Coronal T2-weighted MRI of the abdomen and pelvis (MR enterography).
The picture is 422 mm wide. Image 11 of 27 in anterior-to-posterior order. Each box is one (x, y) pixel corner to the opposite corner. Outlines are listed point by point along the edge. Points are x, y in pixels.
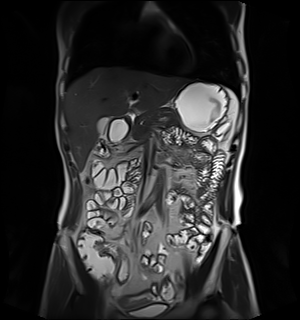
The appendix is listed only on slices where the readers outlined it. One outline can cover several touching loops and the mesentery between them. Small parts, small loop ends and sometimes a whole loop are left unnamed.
The stomach lies in 2 separate regions: box (107, 116) to (130, 144); box (173, 81) to (229, 132).
Duodenum, 3 separate parts: outline 127,112 131,112 135,115 134,119 131,122 124,116 125,113; outline 138,159 140,160 140,162 141,163 141,164 140,165 141,166 140,170 134,167 136,165 135,163 138,160; outline 172,125 177,126 181,129 180,140 176,140 174,144 168,145 171,149 171,154 165,158 162,163 157,163 158,155 164,150 161,147 163,145 159,140 160,131.
The small intestine (jejunum and ileum) lies in 5 separate regions: outline 133,167 141,172 142,177 134,195 135,204 132,215 128,218 124,218 118,209 112,207 110,208 105,204 98,206 100,208 104,208 108,211 110,210 116,213 118,217 113,227 105,226 102,230 104,232 104,239 117,246 124,253 128,262 128,277 126,281 120,286 117,282 117,279 113,276 117,269 116,259 108,251 101,250 99,252 95,248 94,249 96,243 101,243 104,239 98,232 87,227 87,210 85,203 87,200 91,199 97,191 111,191 114,188 118,187 125,178 125,173; outline 153,282 156,282 159,287 161,295 160,301 153,302 138,309 124,309 117,304 117,299 121,295 149,288; outline 159,243 163,244 168,253 163,264 163,272 161,273 153,271 148,266 143,265 140,261 140,258 145,250 149,250 156,256; box (141, 220) to (153, 245); outline 182,129 200,137 208,135 214,140 217,147 225,153 223,177 216,192 216,197 213,201 212,224 210,227 211,239 207,239 194,250 189,250 184,246 170,245 165,239 166,234 177,233 185,227 179,221 179,210 182,203 181,200 178,197 171,204 167,204 165,202 166,193 175,184 180,184 187,193 198,204 200,203 196,197 196,191 198,188 196,183 197,170 189,162 191,150 185,145 178,146 175,144 176,141 181,140.
The cecum lies at box (79, 248) to (116, 279).
The ascending colon occupies outline 86,227 93,232 98,233 102,237 103,240 101,242 97,241 91,248 78,250 75,245 75,241 78,234 84,230.
The transverse colon lies in 2 separate regions: outline 100,139 103,139 104,143 109,148 109,156 107,158 101,159 108,168 115,167 121,161 137,160 134,163 135,165 124,173 124,178 121,183 111,190 97,190 91,178 92,161 94,157 94,154 91,152 93,151 95,145; outline 225,120 229,120 231,125 224,139 218,142 209,135 209,133.
Sigmoid colon, 2 separate parts: box (160, 270) to (176, 302); outline 207,240 211,240 211,246 208,249 204,258 200,262 197,262 195,258 197,255 198,249 200,245.